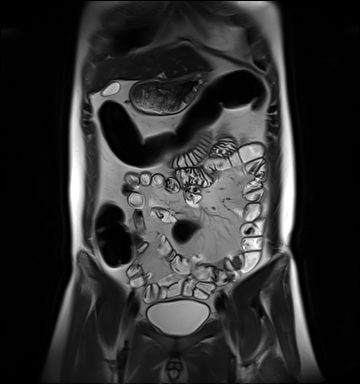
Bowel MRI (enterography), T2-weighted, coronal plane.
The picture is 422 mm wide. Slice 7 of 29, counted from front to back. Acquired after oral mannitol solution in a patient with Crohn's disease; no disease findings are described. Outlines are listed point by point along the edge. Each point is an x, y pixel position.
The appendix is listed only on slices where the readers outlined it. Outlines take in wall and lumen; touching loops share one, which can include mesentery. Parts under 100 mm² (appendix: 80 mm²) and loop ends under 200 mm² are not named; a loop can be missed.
Stomach and bowel:
- Stomach: outline 193,73 205,75 207,77 205,84 207,85 178,113 166,115 143,114 135,110 129,101 128,94 131,86 141,79 158,77 162,80 172,80
- Small intestine: outline 203,134 210,135 213,144 219,137 230,135 240,145 258,141 265,146 264,156 267,164 267,172 263,183 264,194 261,203 262,215 265,217 266,221 260,260 255,267 248,272 242,273 234,281 217,285 204,299 179,295 146,303 143,300 144,287 131,286 128,282 126,269 136,260 145,273 150,272 152,274 148,280 149,283 157,282 172,272 167,260 157,249 161,235 164,235 176,252 182,256 189,258 193,255 201,254 204,257 205,263 214,265 217,265 229,254 236,256 242,252 241,240 243,236 240,232 240,226 245,221 241,214 248,202 244,198 242,191 247,183 254,177 251,173 243,172 242,164 219,172 217,179 211,185 201,189 202,197 196,207 191,207 185,202 181,189 170,193 165,190 163,186 140,185 136,190 144,199 141,209 145,229 142,232 136,230 132,219 135,208 127,202 126,197 121,191 124,175 129,171 137,173 147,171 153,174 160,173 165,177 170,176 174,171 174,169 169,166 171,159 190,149; outline 131,232 136,234 144,241 148,242 148,246 142,253 139,254 136,250 136,245 132,243; outline 155,206 168,210 175,217 176,220 174,222 163,222 155,215 151,214 150,210
- Cecum: outline 124,226 129,228 133,257 123,265 109,267 102,257 96,240
- Ascending colon: outline 106,202 110,202 122,210 125,214 124,225 96,239 94,237 95,218 100,207
- Transverse colon: outline 237,69 251,71 260,77 265,86 266,93 258,95 249,104 236,108 223,108 219,117 210,124 197,139 177,150 168,158 149,167 136,167 123,163 109,149 102,135 97,116 97,111 103,101 114,100 120,103 134,121 143,138 164,132 173,132 185,113 213,79
- Descending colon: outline 266,94 267,94 267,100 264,102 264,105 259,110 252,111 248,108 258,96 264,96
- Sigmoid colon: outline 181,219 195,221 200,225 200,227 190,239 182,244 176,242 172,236 173,225